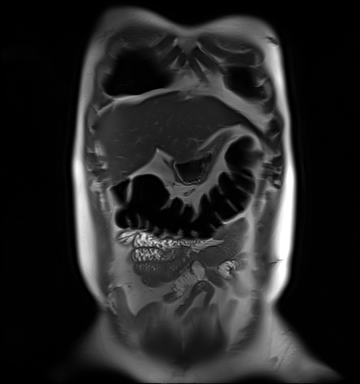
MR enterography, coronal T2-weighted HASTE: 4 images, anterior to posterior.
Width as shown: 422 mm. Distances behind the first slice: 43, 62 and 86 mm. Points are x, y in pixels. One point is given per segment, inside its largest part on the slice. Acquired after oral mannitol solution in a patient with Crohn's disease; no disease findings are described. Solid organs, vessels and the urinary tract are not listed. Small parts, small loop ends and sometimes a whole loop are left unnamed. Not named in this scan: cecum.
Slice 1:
Stomach (195, 171), small intestine (144, 235), transverse colon (144, 203).
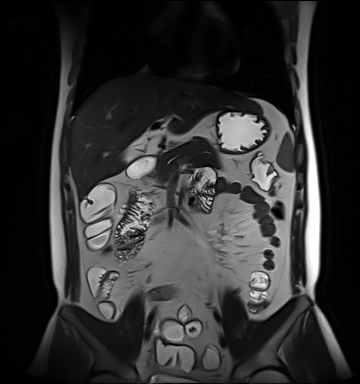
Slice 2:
Stomach (238, 132), duodenum (199, 177), small intestine (136, 222), ascending colon (95, 210), descending colon (263, 173), sigmoid colon (183, 356).
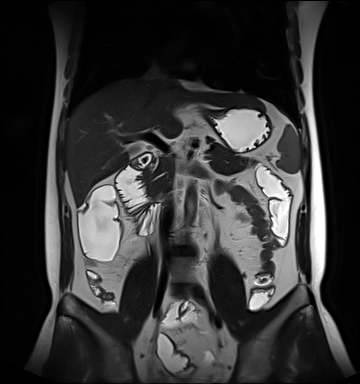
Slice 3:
Stomach (242, 129), duodenum (129, 182), small intestine (267, 277), ascending colon (100, 231), descending colon (280, 197), sigmoid colon (162, 339), rectum (175, 362).
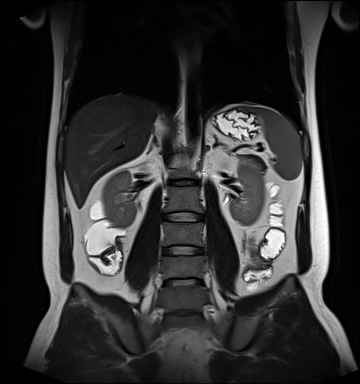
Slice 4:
Stomach (241, 125), small intestine (108, 269), ascending colon (101, 233), descending colon (274, 242).
Summary: stomach (slices 1, 2, 3 and 4); duodenum (slices 2 and 3); small intestine (slices 1, 2, 3 and 4); ascending colon (slices 2, 3 and 4); transverse colon (slice 1); descending colon (slices 2, 3 and 4); sigmoid colon (slices 2 and 3); rectum (slice 3).